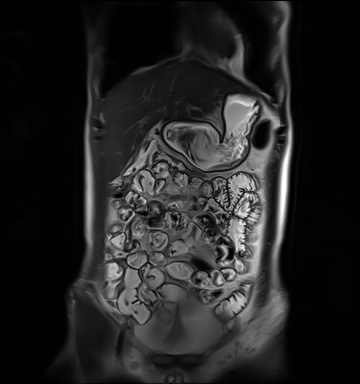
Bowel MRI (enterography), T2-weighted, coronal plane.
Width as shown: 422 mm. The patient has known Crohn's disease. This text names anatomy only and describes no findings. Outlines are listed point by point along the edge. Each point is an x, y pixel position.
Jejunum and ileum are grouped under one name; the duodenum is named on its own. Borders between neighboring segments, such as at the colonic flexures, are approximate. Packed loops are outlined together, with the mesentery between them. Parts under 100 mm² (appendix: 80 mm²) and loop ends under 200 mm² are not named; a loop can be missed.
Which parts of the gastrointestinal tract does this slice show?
This slice shows the stomach, the small intestine (jejunum and ileum) on both sides of the midline, the cecum to the right of the midline, the transverse colon on both sides of the midline, the descending colon to the left of the midline and the sigmoid colon to the left of the midline.
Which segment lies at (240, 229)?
Small intestine (jejunum and ileum).
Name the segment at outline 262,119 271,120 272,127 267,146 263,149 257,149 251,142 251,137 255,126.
Transverse colon.
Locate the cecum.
Outline 113,259 122,266 123,274 117,295 113,299 107,299 101,292 101,274 105,261 111,261.
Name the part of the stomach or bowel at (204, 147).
Stomach.
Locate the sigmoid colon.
Outline 226,297 227,297 228,304 230,305 228,306 236,315 226,323 222,323 215,317 213,308.